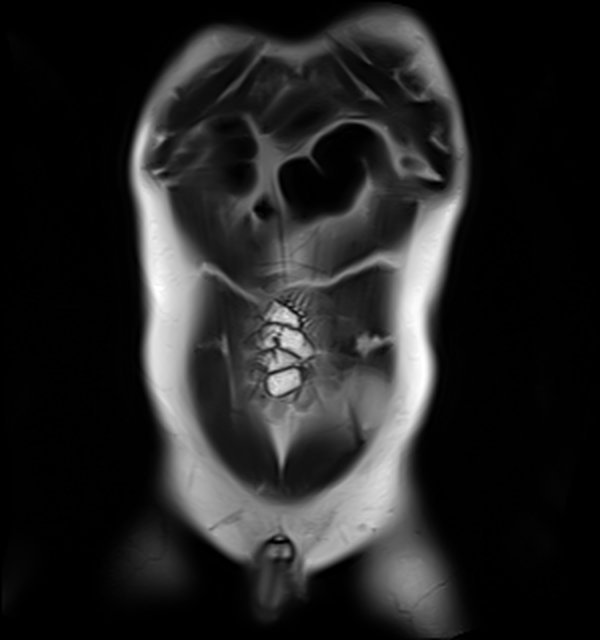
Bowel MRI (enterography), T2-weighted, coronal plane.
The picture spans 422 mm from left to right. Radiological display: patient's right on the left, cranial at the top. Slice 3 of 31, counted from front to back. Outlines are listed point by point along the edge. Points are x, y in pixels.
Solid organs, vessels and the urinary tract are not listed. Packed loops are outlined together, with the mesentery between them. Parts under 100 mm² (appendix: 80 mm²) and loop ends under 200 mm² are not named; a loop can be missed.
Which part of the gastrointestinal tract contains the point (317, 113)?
Stomach.
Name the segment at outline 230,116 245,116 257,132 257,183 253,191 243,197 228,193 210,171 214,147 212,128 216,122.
Transverse colon.
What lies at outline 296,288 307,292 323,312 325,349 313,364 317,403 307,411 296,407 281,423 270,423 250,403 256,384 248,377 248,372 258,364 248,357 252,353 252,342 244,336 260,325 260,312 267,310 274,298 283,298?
Small intestine.
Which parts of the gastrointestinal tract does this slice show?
Seen on this image: the stomach, the small intestine and the transverse colon on both sides.